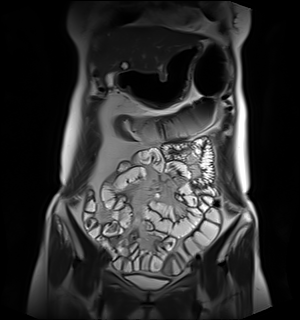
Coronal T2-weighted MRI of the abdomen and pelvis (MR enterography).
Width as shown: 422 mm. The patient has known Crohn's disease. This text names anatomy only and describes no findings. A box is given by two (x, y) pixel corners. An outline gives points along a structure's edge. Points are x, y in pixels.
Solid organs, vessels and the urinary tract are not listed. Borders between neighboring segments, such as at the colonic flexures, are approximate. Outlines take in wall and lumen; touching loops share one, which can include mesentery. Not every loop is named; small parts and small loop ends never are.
The slice passes through the stomach on both sides, the jejunum/ileum on both sides, the transverse colon on both sides and the sigmoid colon.
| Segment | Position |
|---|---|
| stomach | outline (199, 42) (204, 44) (204, 48) (200, 56) (193, 64) (189, 95) (180, 102) (175, 103) (164, 109) (152, 109) (118, 88) (113, 82) (115, 74) (121, 70) (142, 69) (159, 72) (163, 68) (164, 63) (176, 52) |
| jejunum/ileum | outline (211, 133) (214, 133) (212, 148) (214, 153) (213, 163) (216, 175) (213, 183) (219, 190) (219, 195) (214, 198) (212, 205) (203, 213) (202, 219) (197, 227) (188, 235) (177, 240) (175, 246) (168, 253) (159, 271) (151, 272) (139, 270) (125, 273) (115, 269) (112, 266) (109, 252) (95, 239) (92, 238) (83, 226) (82, 212) (86, 192) (89, 189) (92, 189) (94, 192) (96, 203) (94, 217) (97, 221) (100, 224) (109, 222) (112, 220) (111, 211) (105, 208) (103, 205) (99, 192) (103, 181) (116, 170) (121, 161) (130, 161) (131, 157) (137, 151) (150, 147) (158, 148) (162, 143) (167, 141) (192, 141) (198, 137) (209, 135), minus the area inside outline (190, 159) (197, 160) (197, 165) (200, 170) (200, 175) (193, 178) (192, 177) (192, 171) (189, 168) (187, 163), outline (146, 165) (151, 165) (157, 173) (164, 173) (172, 180) (177, 186) (176, 190) (173, 193) (173, 197) (181, 204) (178, 206) (174, 206) (157, 200) (161, 196) (161, 194) (157, 191) (153, 194) (154, 199) (150, 200) (143, 208) (141, 220) (143, 227) (150, 235) (155, 237) (152, 250) (140, 248) (138, 241) (140, 234) (137, 229) (131, 230) (126, 238) (120, 238) (134, 220) (133, 207) (130, 203) (129, 198) (123, 191) (130, 184) (135, 184) (147, 176) and outline (112, 238) (116, 238) (117, 239) (118, 239) (115, 245) (113, 245) (111, 243) (111, 239) |
| transverse colon | outline (212, 44) (217, 45) (221, 49) (225, 58) (225, 69) (227, 74) (226, 85) (218, 97) (219, 110) (217, 120) (213, 125) (196, 135) (179, 140) (160, 139) (156, 141) (149, 141) (142, 139) (135, 141) (124, 139) (115, 132) (113, 122) (119, 115) (128, 115) (136, 119) (161, 116) (173, 113) (182, 106) (190, 104) (193, 101) (200, 98) (202, 96) (194, 85) (194, 67) (196, 61) (205, 51) (206, 48) |
| sigmoid colon | outline (217, 199) (220, 201) (219, 209) (222, 215) (222, 225) (217, 236) (210, 244) (190, 259) (180, 274) (176, 276) (164, 274) (161, 270) (167, 257) (170, 254) (174, 254) (181, 248) (184, 238) (198, 227) (203, 219) (204, 213) (213, 205) (214, 201) |